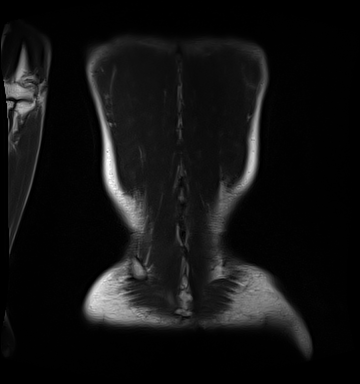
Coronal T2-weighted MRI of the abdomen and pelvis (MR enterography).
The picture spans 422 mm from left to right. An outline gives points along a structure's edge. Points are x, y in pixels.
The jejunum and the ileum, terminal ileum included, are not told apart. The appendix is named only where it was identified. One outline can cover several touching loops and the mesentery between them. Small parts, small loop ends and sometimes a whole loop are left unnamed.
No stomach, small bowel, colon or rectum is identified on this slice.